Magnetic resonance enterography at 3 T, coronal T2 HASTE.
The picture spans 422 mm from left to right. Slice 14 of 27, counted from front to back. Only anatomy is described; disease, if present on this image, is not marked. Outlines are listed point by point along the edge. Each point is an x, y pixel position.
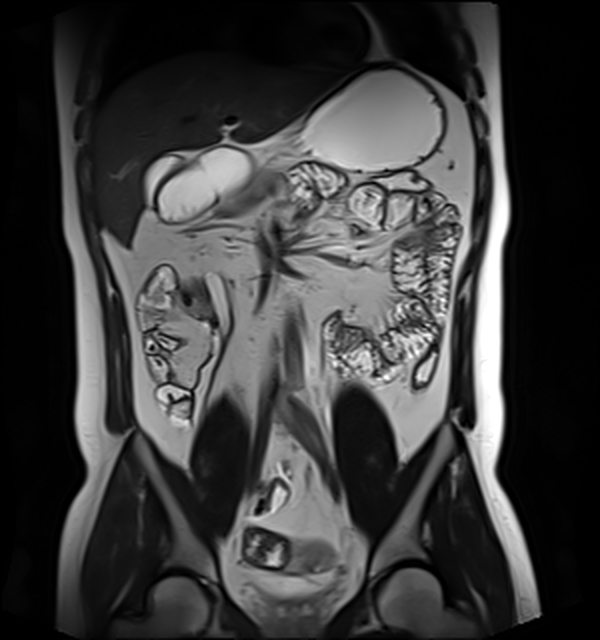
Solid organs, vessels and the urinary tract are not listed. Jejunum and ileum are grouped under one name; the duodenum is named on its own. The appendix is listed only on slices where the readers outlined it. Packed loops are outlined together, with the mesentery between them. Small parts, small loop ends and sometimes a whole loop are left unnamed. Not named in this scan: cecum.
This slice shows the stomach on both sides, the duodenum, the small intestine on both sides, the ascending colon on the right side, the transverse colon on the left side, the descending colon on the left side and the sigmoid colon on both sides.
Bowel segments:
- Stomach: outline 220,144 247,150 255,158 257,167 251,181 243,189 222,197 191,221 173,225 160,221 152,209 152,196 160,178 193,160 200,152; outline 374,66 405,68 435,88 447,110 447,131 439,149 413,169 373,177 367,173 340,171 323,163 308,161 307,157 296,153 286,141 288,132 348,78
- Duodenum: outline 292,178 303,180 310,190 323,196 323,201 313,213 304,213 292,199
- Small intestine: outline 160,264 171,266 177,272 179,291 175,294 175,307 159,324 159,329 187,340 181,349 168,353 162,347 161,353 171,366 171,383 193,390 187,416 193,425 189,429 172,427 160,411 154,399 156,382 148,375 146,356 140,351 140,338 134,329 138,290; outline 274,478 283,478 287,482 289,499 273,513 252,515 252,502 258,494 268,489; outline 302,162 315,162 335,168 347,176 349,183 333,199 324,199 321,193 310,189 299,177 292,177 288,185 286,172; outline 362,182 381,184 392,192 429,192 435,188 448,202 457,206 461,224 441,339 434,341 421,355 406,359 397,377 383,385 372,385 357,375 347,379 340,377 324,357 320,335 322,322 337,310 346,324 365,328 377,338 384,331 388,310 402,297 390,279 390,248 394,240 413,232 414,226 408,223 399,229 354,235 350,228 356,218 348,211 346,198 350,190
- Ascending colon: outline 208,270 223,278 229,288 229,303 233,306 233,333 219,359 206,359 212,333 210,322 194,319 176,301 184,280 203,278
- Transverse colon: outline 402,170 417,170 422,176 431,178 435,185 429,191 392,191 372,181 374,176 391,176
- Descending colon: outline 438,340 439,359 431,385 423,393 414,395 410,391 412,370 424,352
- Sigmoid colon: outline 246,526 261,526 284,536 293,536 296,540 323,538 335,550 335,563 329,571 299,575 258,569 242,559 242,532